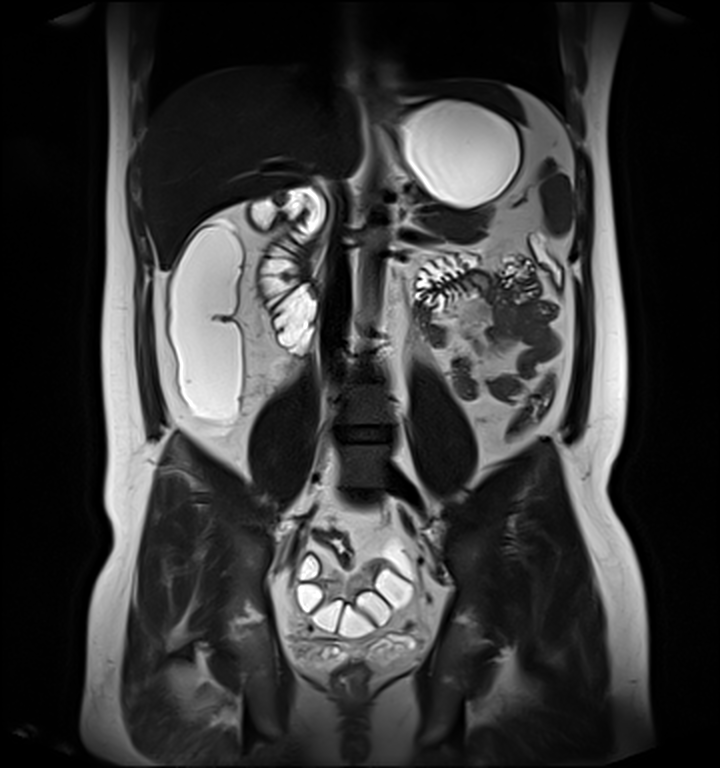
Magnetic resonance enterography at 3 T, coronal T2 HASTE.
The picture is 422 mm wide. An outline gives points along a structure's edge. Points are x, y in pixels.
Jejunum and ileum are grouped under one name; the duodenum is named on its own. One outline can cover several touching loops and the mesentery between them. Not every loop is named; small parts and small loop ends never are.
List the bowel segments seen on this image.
Seen on this image: the stomach on both sides of the midline, the duodenum on the patient's right, the jejunum/ileum on both sides of the midline, the ascending colon on the patient's right, the descending colon on the patient's left, the sigmoid colon and the rectum.
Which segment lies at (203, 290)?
Ascending colon.
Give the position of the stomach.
Outline 270,190 283,194 287,211 273,231 262,233 246,223 244,208 250,200; outline 440,96 481,102 517,124 523,136 523,165 501,197 473,209 454,209 430,197 402,167 394,137 396,118 414,104.
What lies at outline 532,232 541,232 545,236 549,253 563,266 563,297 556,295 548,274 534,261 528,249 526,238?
Descending colon.